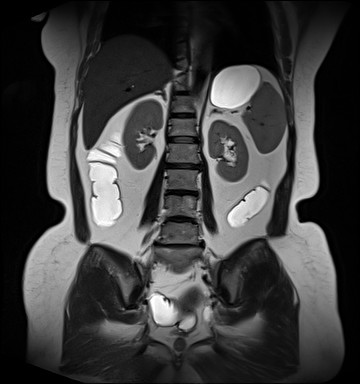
Bowel MRI (enterography), T2-weighted, coronal plane.
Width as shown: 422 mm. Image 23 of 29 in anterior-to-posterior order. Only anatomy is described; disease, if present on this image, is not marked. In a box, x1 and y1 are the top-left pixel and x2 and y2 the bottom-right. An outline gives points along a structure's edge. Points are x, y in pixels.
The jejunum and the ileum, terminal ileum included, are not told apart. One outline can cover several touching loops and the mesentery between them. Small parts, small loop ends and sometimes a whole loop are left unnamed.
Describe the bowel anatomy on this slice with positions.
The stomach occupies box x1=208 y1=64 x2=262 y2=109.
The ascending colon lies at box x1=86 y1=130 x2=123 y2=228.
The descending colon lies at outline 263,178 266,179 269,188 269,197 266,204 258,213 253,215 242,225 238,227 231,227 226,221 226,213 241,199 247,191 257,185.
The sigmoid colon is seen at box x1=147 y1=291 x2=182 y2=326.
Rectum: outline 189,310 193,311 196,315 196,321 194,324 195,328 186,336 183,337 186,341 186,347 179,351 174,347 174,341 184,336 171,333 170,331 177,326 183,313.